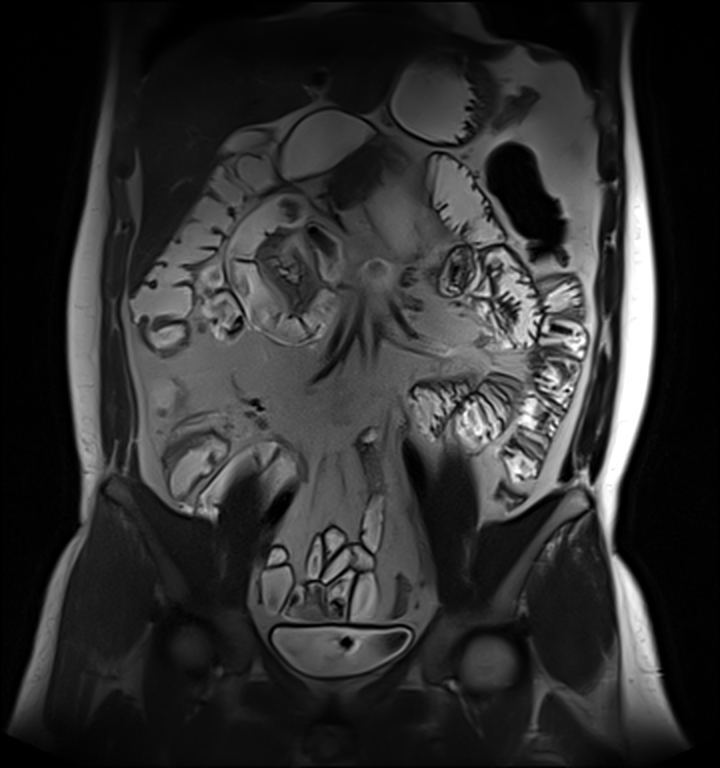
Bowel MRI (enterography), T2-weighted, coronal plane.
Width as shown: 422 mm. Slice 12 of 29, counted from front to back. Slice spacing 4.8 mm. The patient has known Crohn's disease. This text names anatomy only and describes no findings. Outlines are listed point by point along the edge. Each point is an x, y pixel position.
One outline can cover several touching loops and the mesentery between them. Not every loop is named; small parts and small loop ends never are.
The slice passes through the stomach, the duodenum, the small intestine on both sides of the midline, the cecum to the right of the midline, the ascending colon to the right of the midline, the transverse colon to the right of the midline, the descending colon to the left of the midline and the sigmoid colon to the left of the midline.
Stomach, 2 separate parts: outline (384, 170) (392, 176) (407, 176) (421, 196) (421, 207) (413, 218) (421, 232) (421, 247) (405, 257) (390, 253) (360, 215); outline (428, 52) (455, 52) (489, 70) (495, 80) (493, 113) (481, 133) (463, 147) (434, 147) (416, 141) (402, 133) (386, 111) (400, 70).
Duodenum: outline (326, 106) (363, 118) (371, 132) (367, 141) (327, 173) (299, 183) (276, 183) (278, 170) (272, 158) (278, 144) (294, 122).
The small intestine appears in 6 parts: outline (282, 188) (311, 190) (315, 200) (313, 217) (331, 226) (339, 238) (343, 291) (337, 317) (323, 337) (305, 343) (280, 345) (255, 331) (246, 331) (231, 341) (216, 341) (198, 325) (198, 270) (222, 255) (238, 222) (251, 214) (254, 206) (270, 192), excluding the area inside outline (308, 246) (311, 246) (313, 250) (315, 269) (323, 285) (319, 288) (317, 295) (306, 299) (302, 295) (302, 288) (310, 268) (304, 259) (302, 248) (307, 248); outline (232, 460) (235, 461) (219, 502) (217, 517) (200, 517) (196, 511) (198, 488); outline (266, 438) (283, 440) (301, 462) (299, 475) (281, 487) (276, 487) (248, 459) (248, 450); outline (366, 428) (379, 432) (377, 467) (385, 496) (385, 523) (383, 541) (375, 556) (375, 575) (381, 590) (381, 611) (387, 612) (387, 619) (369, 625) (284, 621) (270, 613) (258, 597) (256, 582) (264, 552) (270, 544) (283, 544) (295, 575) (303, 578) (304, 558) (314, 534) (335, 524) (345, 530) (350, 540) (358, 537) (370, 488) (356, 440); outline (376, 256) (387, 258) (397, 270) (401, 278) (399, 295) (390, 297) (385, 291) (380, 293) (368, 287) (362, 264); outline (434, 152) (457, 158) (473, 172) (505, 228) (507, 245) (517, 252) (534, 278) (575, 274) (583, 286) (585, 327) (589, 334) (587, 355) (573, 403) (535, 479) (512, 483) (506, 475) (500, 448) (512, 435) (513, 425) (481, 453) (472, 455) (453, 441) (428, 441) (414, 429) (406, 413) (408, 390) (420, 380) (458, 376) (481, 380) (501, 374) (515, 378) (524, 388) (530, 385) (528, 352) (478, 347) (476, 340) (482, 335) (482, 324) (476, 314) (461, 301) (438, 295) (428, 277) (446, 250) (456, 243) (430, 207) (424, 189) (424, 162).
Cecum: outline (202, 430) (219, 432) (229, 440) (229, 447) (201, 483) (172, 499) (160, 458) (168, 446).
The ascending colon lies in 2 separate regions: outline (236, 164) (247, 195) (235, 229) (221, 251) (197, 270) (195, 305) (185, 318) (185, 337) (175, 349) (154, 349) (130, 319) (128, 296) (174, 237) (216, 170); outline (174, 380) (183, 386) (183, 395) (177, 400) (179, 405) (173, 411) (160, 409) (154, 403) (152, 392).
The transverse colon lies at outline (244, 156) (265, 156) (277, 170) (271, 191) (259, 199) (250, 195) (238, 171) (238, 162).
The descending colon lies in 2 separate regions: outline (502, 142) (529, 146) (537, 154) (545, 187) (561, 200) (569, 220) (567, 267) (555, 261) (532, 265) (526, 242) (512, 229) (504, 210) (488, 191) (486, 160); outline (522, 84) (539, 90) (541, 99) (537, 107) (528, 111) (517, 125) (507, 129) (496, 127) (494, 120) (502, 113) (506, 96) (513, 94).
The sigmoid colon appears in 2 parts: outline (396, 574) (403, 574) (407, 578) (411, 584) (411, 591) (405, 613) (399, 619) (388, 619) (386, 614) (390, 611) (394, 599); outline (500, 480) (518, 492) (527, 492) (527, 501) (508, 511) (494, 499) (494, 488).